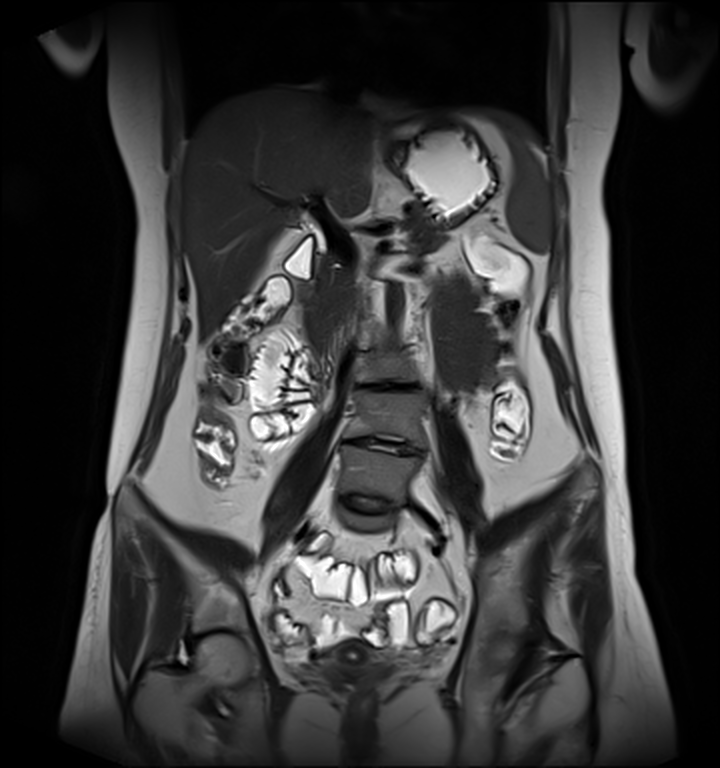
Magnetic resonance enterography at 3 T, coronal T2 HASTE.
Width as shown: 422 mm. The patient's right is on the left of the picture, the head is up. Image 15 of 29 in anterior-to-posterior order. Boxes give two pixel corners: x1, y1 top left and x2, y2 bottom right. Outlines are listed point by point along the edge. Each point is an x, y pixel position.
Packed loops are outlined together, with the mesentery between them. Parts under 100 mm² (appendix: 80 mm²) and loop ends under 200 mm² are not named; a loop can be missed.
Seen on this image: the stomach, the duodenum, the small intestine (jejunum and ileum) on both sides, the ascending colon on the right side, the transverse colon on the right side, the descending colon on the left side and the sigmoid colon on the left side.
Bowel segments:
- Stomach: box x1=384 y1=122 x2=499 y2=229
- Duodenum: box x1=282 y1=234 x2=317 y2=281; outline 336,338 339,338 341,347 335,369 329,381 322,381 318,358
- Small intestine (jejunum and ileum): box x1=244 y1=326 x2=323 y2=453; box x1=270 y1=608 x2=349 y2=649; outline 320,530 333,536 329,553 340,562 363,564 378,552 400,548 417,552 421,567 407,594 409,639 405,645 372,647 360,635 374,617 373,601 352,607 345,601 314,597 306,578 294,565 294,556; box x1=462 y1=360 x2=497 y2=385
- Ascending colon: outline 236,306 245,314 247,323 261,331 247,346 249,365 243,378 243,399 225,408 237,432 235,465 227,485 214,489 202,479 192,428 200,405 198,384 204,379 208,346
- Transverse colon: box x1=240 y1=274 x2=291 y2=329
- Descending colon: outline 476,234 487,234 521,252 533,266 531,301 521,316 513,361 502,357 504,332 494,315 496,300 470,271 462,253 464,236; box x1=488 y1=364 x2=533 y2=463
- Sigmoid colon: box x1=414 y1=596 x2=457 y2=647